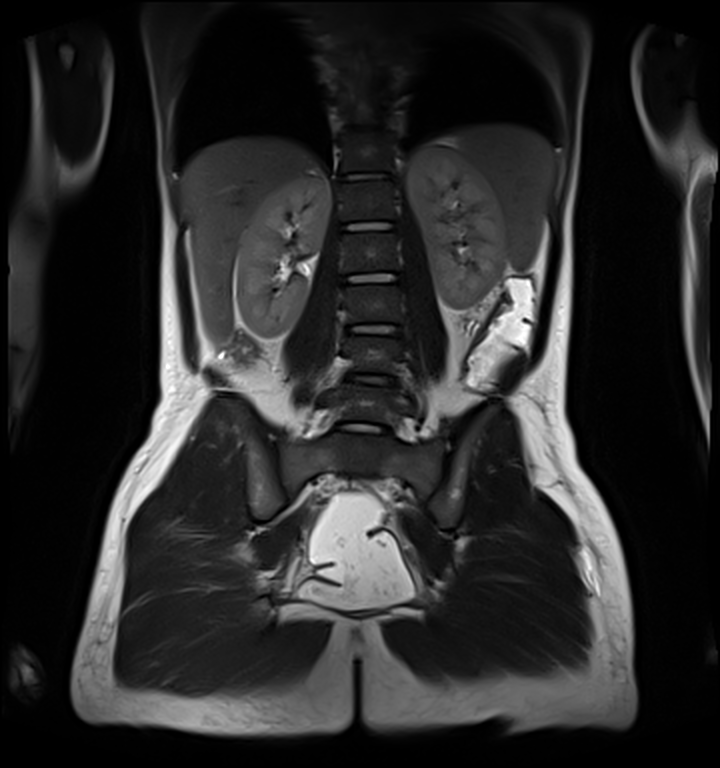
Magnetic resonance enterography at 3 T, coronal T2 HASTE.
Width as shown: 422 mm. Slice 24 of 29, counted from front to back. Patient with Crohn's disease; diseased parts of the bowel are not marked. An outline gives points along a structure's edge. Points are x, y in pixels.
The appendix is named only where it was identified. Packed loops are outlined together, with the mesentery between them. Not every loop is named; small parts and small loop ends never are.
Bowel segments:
- Ascending colon: outline 238,328 245,330 257,344 257,353 247,365 238,363 228,351
- Descending colon: outline 510,274 531,274 535,280 529,339 487,381 468,389 458,379 462,358 496,303 500,282
- Sigmoid colon: outline 340,488 369,488 379,494 389,508 387,525 339,537 310,533 320,508
- Rectum: outline 378,528 389,528 401,544 417,588 411,601 383,611 338,613 302,601 296,595 298,584 312,573 306,559 310,534 339,538